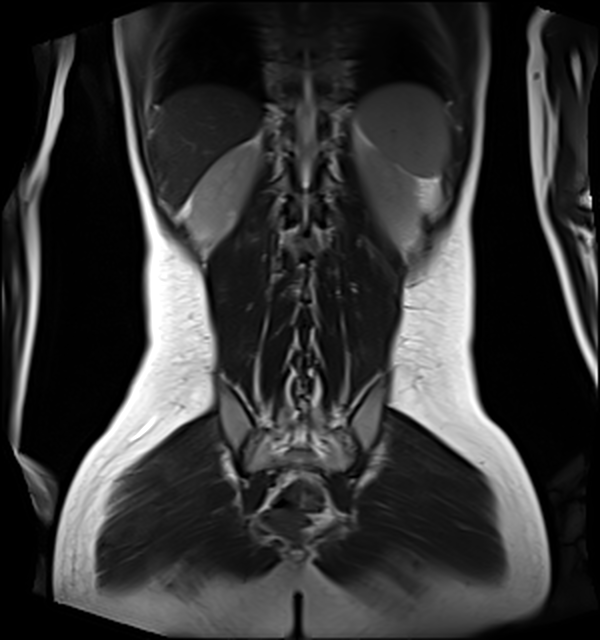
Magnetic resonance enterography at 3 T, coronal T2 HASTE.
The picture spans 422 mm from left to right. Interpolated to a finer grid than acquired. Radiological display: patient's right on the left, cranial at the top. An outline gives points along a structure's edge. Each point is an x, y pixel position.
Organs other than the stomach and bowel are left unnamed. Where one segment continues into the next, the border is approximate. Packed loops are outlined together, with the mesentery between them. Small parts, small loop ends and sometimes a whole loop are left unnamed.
The slice passes through the rectum.
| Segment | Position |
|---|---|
| rectum | outline (294, 478) (305, 478) (319, 484) (327, 496) (327, 509) (311, 518) (313, 525) (301, 532) (303, 537) (299, 541) (288, 541) (277, 529) (262, 523) (256, 514) (271, 508) (276, 492) |